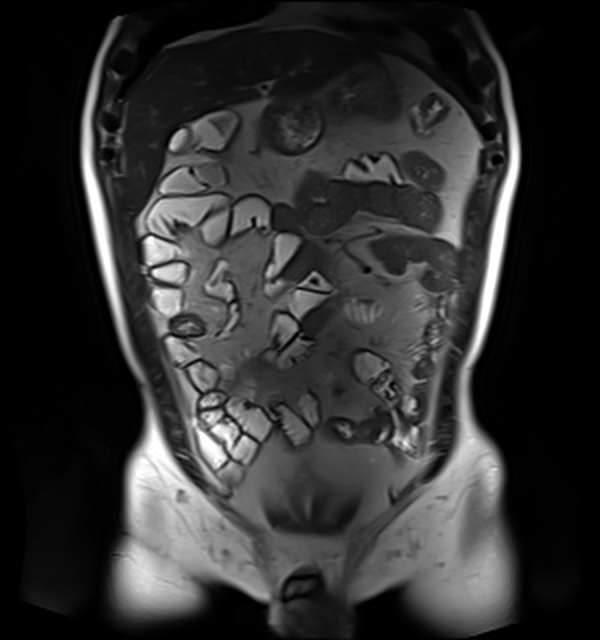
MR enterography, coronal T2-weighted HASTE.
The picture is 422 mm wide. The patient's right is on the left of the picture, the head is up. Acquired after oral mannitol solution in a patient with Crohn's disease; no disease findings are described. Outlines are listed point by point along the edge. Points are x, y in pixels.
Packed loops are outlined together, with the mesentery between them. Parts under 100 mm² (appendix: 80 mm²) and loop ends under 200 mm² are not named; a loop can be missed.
The slice passes through the stomach, the small intestine on both sides, the ascending colon on the right side and the transverse colon on both sides.
{"stomach": "outline (374, 60) (387, 62) (399, 80) (401, 115) (395, 123) (384, 125) (365, 113) (356, 113) (343, 121) (326, 121) (319, 143) (301, 155) (284, 155) (272, 147) (270, 136) (260, 125) (260, 116) (270, 102) (317, 96) (333, 88) (346, 72)", "small intestine": "outline (404, 152) (423, 154) (443, 168) (445, 179) (435, 192) (443, 219) (433, 237) (447, 242) (459, 254) (459, 275) (447, 296) (439, 361) (425, 384) (427, 409) (419, 424) (423, 436) (421, 453) (412, 457) (391, 443) (344, 443) (330, 435) (322, 423) (313, 432) (313, 439) (301, 449) (292, 449) (284, 436) (274, 431) (261, 444) (255, 461) (245, 468) (241, 481) (230, 483) (218, 479) (198, 453) (192, 425) (194, 402) (182, 391) (178, 374) (160, 341) (168, 329) (166, 318) (150, 305) (148, 299) (150, 270) (140, 263) (140, 236) (146, 231) (142, 223) (144, 212) (150, 202) (162, 194) (209, 196) (227, 192) (235, 198) (242, 192) (263, 192) (272, 204) (289, 204) (294, 195) (296, 176) (306, 170) (319, 170) (322, 176) (338, 180) (355, 178) (366, 184) (411, 184) (400, 173) (400, 156), minus the area inside outline (358, 212) (375, 212) (382, 218) (397, 218) (404, 226) (425, 234) (400, 233) (382, 237) (373, 242) (371, 251) (390, 276) (403, 276) (410, 264) (423, 264) (417, 281) (429, 295) (416, 291) (411, 311) (421, 314) (428, 306) (433, 306) (435, 317) (423, 326) (419, 341) (407, 350) (413, 364) (411, 375) (415, 380) (411, 391) (404, 391) (387, 357) (373, 349) (358, 347) (349, 354) (349, 371) (353, 379) (367, 386) (381, 403) (373, 408) (369, 417) (359, 421) (345, 415) (330, 415) (324, 421) (320, 398) (311, 389) (300, 391) (288, 403) (275, 391) (265, 395) (258, 393) (258, 384) (248, 376) (269, 376) (278, 370) (291, 370) (312, 353) (316, 338) (330, 321) (328, 308) (330, 300) (338, 295) (338, 280) (330, 273) (326, 252) (317, 243) (308, 241) (302, 232) (309, 232) (316, 238) (327, 238) (334, 232) (345, 230) and outline (188, 232) (195, 232) (197, 241) (210, 250) (219, 250) (228, 240) (248, 232) (271, 236) (269, 255) (261, 270) (261, 291) (270, 300) (283, 298) (285, 301) (283, 307) (271, 312) (269, 345) (255, 359) (246, 361) (235, 370) (239, 379) (231, 393) (224, 387) (224, 372) (200, 353) (198, 338) (206, 335) (206, 322) (197, 313) (184, 309) (182, 286) (188, 281) (192, 266) (178, 236); outline (218, 258) (225, 258) (229, 262) (229, 275) (241, 302) (241, 319) (227, 337) (216, 337) (216, 332) (226, 321) (226, 306) (219, 299) (208, 297) (202, 289) (204, 280); outline (348, 298) (373, 300) (379, 306) (377, 319) (365, 325) (350, 321) (344, 313) (344, 302)", "ascending colon": "outline (196, 162) (221, 162) (227, 170) (225, 185) (203, 193) (158, 193) (154, 189) (154, 184) (176, 166)", "transverse colon": "outline (218, 108) (235, 110) (243, 123) (239, 126) (235, 139) (223, 151) (208, 153) (194, 143) (192, 126) (200, 114); outline (378, 152) (391, 152) (397, 158) (399, 173) (405, 178) (405, 183) (366, 183) (340, 173) (348, 160); outline (430, 92) (437, 92) (449, 104) (449, 111) (447, 117) (425, 135) (418, 135) (410, 125) (410, 106)"}